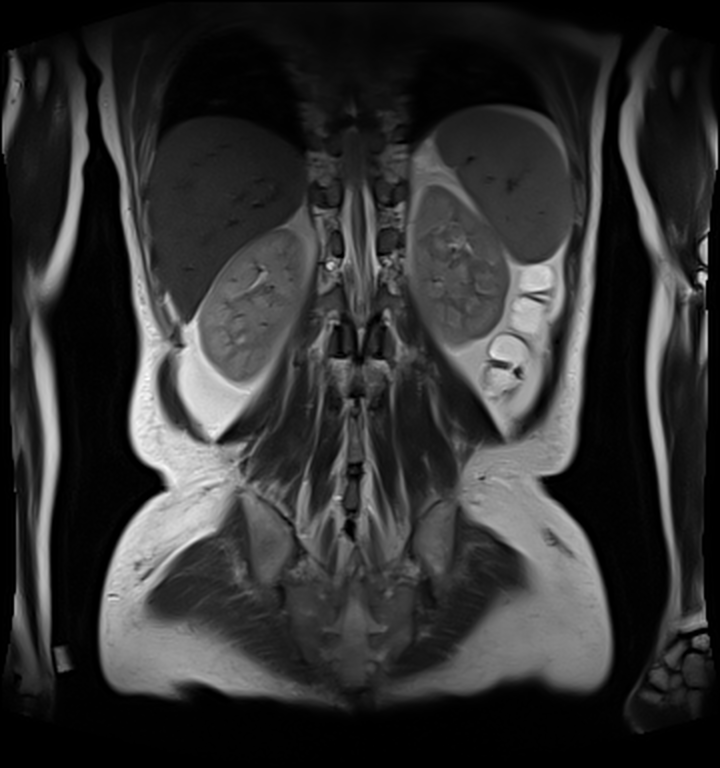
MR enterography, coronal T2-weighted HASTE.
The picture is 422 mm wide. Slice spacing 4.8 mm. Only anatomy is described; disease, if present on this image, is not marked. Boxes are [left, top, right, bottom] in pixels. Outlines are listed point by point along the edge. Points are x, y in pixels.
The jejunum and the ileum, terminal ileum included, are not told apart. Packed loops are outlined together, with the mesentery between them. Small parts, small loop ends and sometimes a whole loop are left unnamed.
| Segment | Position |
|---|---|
| stomach | box [412, 136, 437, 167] |
| descending colon | outline 538,262 551,264 557,274 555,301 547,323 531,340 533,351 521,385 511,397 494,399 484,385 486,346 508,327 520,268 |